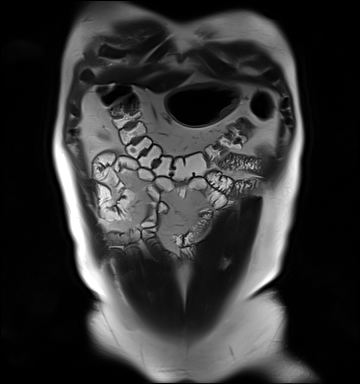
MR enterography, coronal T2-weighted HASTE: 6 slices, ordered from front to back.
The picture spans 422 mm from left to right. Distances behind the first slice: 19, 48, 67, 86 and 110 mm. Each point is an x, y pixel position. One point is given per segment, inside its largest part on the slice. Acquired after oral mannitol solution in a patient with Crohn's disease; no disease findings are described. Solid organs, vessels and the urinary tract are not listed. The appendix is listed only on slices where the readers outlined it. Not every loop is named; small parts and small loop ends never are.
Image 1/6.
Stomach (198, 105), small intestine (103, 191), transverse colon (123, 104).
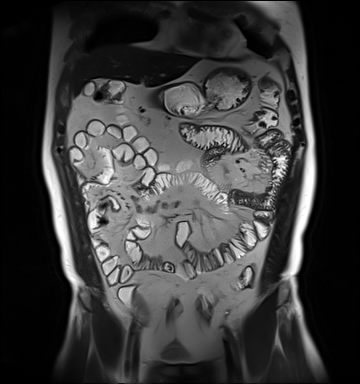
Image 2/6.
Stomach (225, 89), small intestine (93, 224), transverse colon (111, 92), sigmoid colon (121, 292).
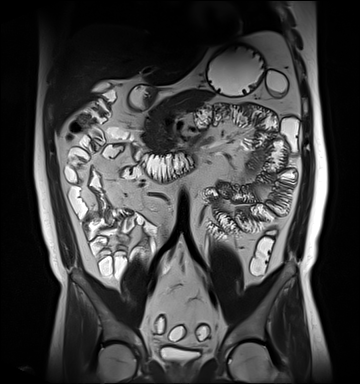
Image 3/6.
Stomach (237, 69), duodenum (164, 169), small intestine (291, 175), cecum (92, 228), transverse colon (87, 122), descending colon (289, 129), sigmoid colon (258, 265).
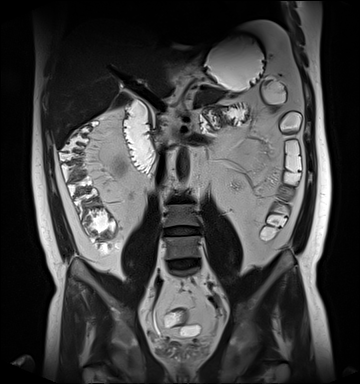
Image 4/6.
Stomach (236, 62), duodenum (136, 124), small intestine (235, 113), cecum (97, 236), ascending colon (85, 198), transverse colon (87, 128), descending colon (289, 124), sigmoid colon (179, 317).
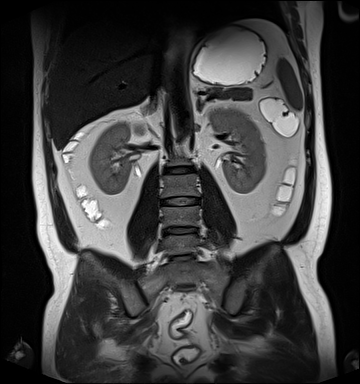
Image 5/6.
Stomach (235, 55), ascending colon (90, 206), descending colon (285, 122), sigmoid colon (187, 315), rectum (184, 355).
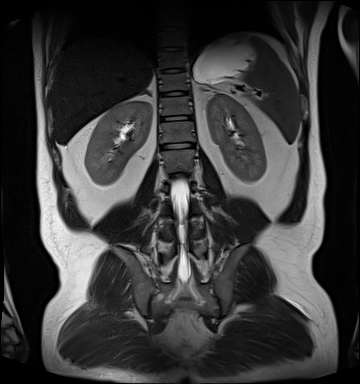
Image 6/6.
Stomach (227, 58).
Summary: stomach on images 1, 2, 3, 4, 5 and 6; duodenum on images 3 and 4; small intestine on images 1, 2, 3 and 4; cecum on images 3 and 4; ascending colon on images 4 and 5; transverse colon on images 1, 2, 3 and 4; descending colon on images 3, 4 and 5; sigmoid colon on images 2, 3, 4 and 5; rectum on image 5.